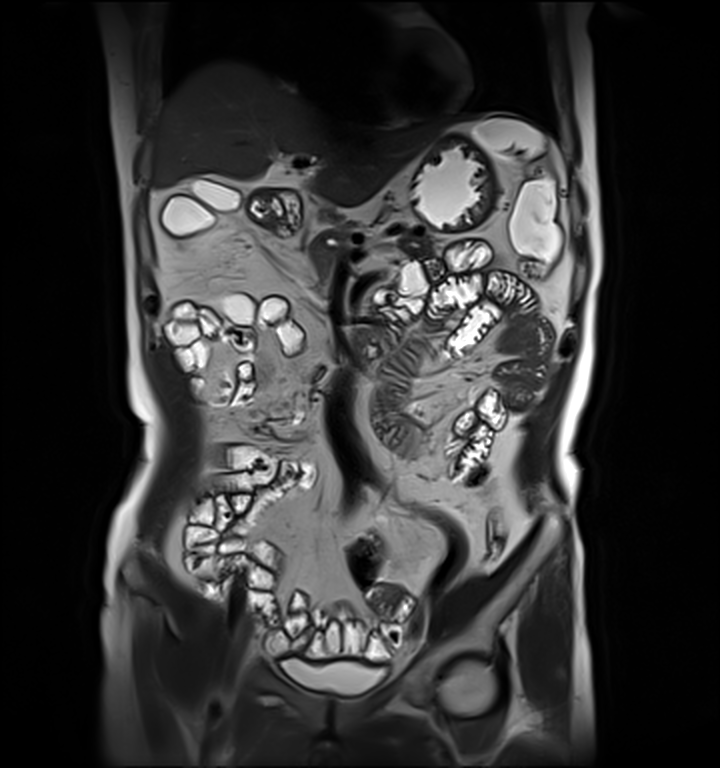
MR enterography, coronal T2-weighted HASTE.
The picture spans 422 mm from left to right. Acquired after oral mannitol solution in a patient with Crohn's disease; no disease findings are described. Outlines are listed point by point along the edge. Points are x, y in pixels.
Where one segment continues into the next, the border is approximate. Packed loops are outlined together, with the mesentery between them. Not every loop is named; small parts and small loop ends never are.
Stomach, 2 separate parts: outline 262,186 273,186 279,203 283,204 283,211 271,231 262,229 244,215 246,194; outline 450,132 461,132 489,154 499,184 499,201 491,215 465,233 438,233 418,221 410,209 410,186 418,164 436,145 434,142.
The duodenum lies in 2 separate regions: outline 276,186 295,188 303,196 303,221 291,235 274,233 274,224 284,211 284,200; outline 406,260 423,266 429,284 423,298 421,319 412,323 405,337 393,349 384,351 377,361 360,361 352,351 352,332 372,326 387,330 392,325 387,313 370,317 368,296 376,291 380,282 391,282 398,275 400,264.
The small intestine (jejunum and ileum) appears in 4 parts: outline 228,292 247,292 258,302 268,294 285,294 291,302 289,315 307,328 307,351 295,357 284,357 273,329 260,329 253,323 247,326 257,336 253,350 255,363 251,366 257,372 253,392 255,401 247,409 214,409 210,403 222,399 224,370 236,383 236,360 240,353 237,349 222,343 221,337 209,342 213,351 201,372 205,376 205,385 194,395 188,383 194,372 186,371 180,365 162,335 162,326 170,319 170,308 180,298 189,298 196,306 209,304 219,312; outline 230,440 277,452 292,462 313,462 319,474 315,487 295,495 282,493 263,508 253,529 239,536 248,546 267,540 277,550 279,565 273,578 273,593 281,619 286,615 284,606 290,592 301,590 307,594 307,607 312,610 335,612 340,604 345,604 356,616 387,624 368,609 366,592 376,582 395,582 413,590 419,602 419,613 407,626 407,643 399,657 376,661 345,653 327,659 308,659 301,653 289,657 268,655 264,632 274,630 266,629 261,611 250,609 248,572 244,569 238,575 239,567 233,570 235,577 225,603 208,601 200,595 198,584 210,576 190,575 180,557 186,514 198,493 196,488 206,476 236,471 218,465 212,457 222,442; outline 410,336 421,340 423,357 403,394 401,411 417,418 429,432 427,449 419,459 392,453 372,431 370,423 370,394 376,389 376,370; outline 472,236 483,236 495,250 491,263 482,270 499,268 527,280 531,291 537,294 537,315 555,328 555,343 543,362 547,376 543,387 533,392 535,397 521,413 509,414 501,433 497,429 493,432 491,453 474,465 467,477 452,483 446,477 442,454 454,418 470,406 473,408 474,400 490,386 503,398 508,390 492,377 494,368 508,358 520,357 496,349 506,322 522,313 519,307 453,363 440,361 434,344 460,323 466,308 458,307 448,315 439,331 422,327 424,298 430,284 428,270 420,258 437,258 446,244.
The transverse colon occupies outline 170,194 199,198 217,212 217,225 187,239 170,239 158,223 160,206.
The descending colon lies in 2 separate regions: outline 480,464 487,464 491,468 487,481 493,484 493,491 489,497 482,491 486,487 485,483 473,489 466,489 462,485 472,470; outline 488,114 523,118 551,142 551,163 559,180 563,259 559,269 547,279 530,281 516,269 520,256 510,247 506,214 516,197 522,164 505,153 482,149 470,135 472,124.
The sigmoid colon appears in 2 parts: outline 364,528 375,528 385,540 385,559 389,562 389,569 385,577 367,591 358,591 346,571 344,548 352,541 352,536; outline 494,506 503,514 503,527 509,532 509,539 503,546 503,553 493,563 482,565 480,562 486,553 484,514.